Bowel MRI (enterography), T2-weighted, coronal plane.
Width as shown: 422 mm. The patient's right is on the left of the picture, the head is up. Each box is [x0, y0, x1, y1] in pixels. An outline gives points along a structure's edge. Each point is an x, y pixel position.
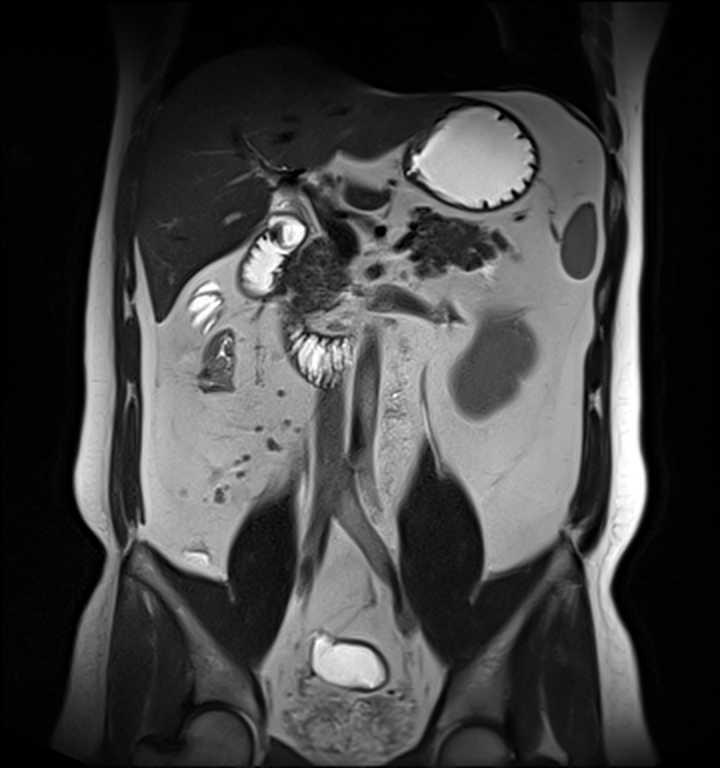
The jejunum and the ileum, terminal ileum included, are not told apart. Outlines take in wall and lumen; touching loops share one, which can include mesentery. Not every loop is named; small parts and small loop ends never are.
{"stomach": "box [402, 100, 539, 213]", "duodenum": "box [238, 210, 309, 299]; outline 294,298 303,308 310,328 330,336 351,334 355,338 355,365 339,391 324,391 308,383 282,349 278,304", "small intestine (jejunum and ileum)": "box [184, 540, 211, 567]", "cecum": "box [198, 326, 237, 393]", "ascending colon": "box [188, 280, 223, 335]", "sigmoid colon": "box [308, 630, 391, 693]"}